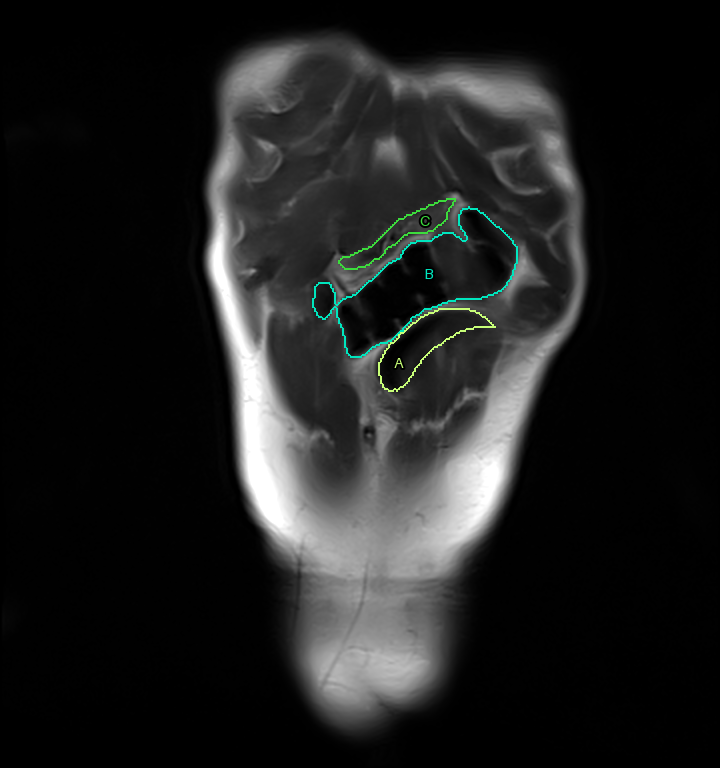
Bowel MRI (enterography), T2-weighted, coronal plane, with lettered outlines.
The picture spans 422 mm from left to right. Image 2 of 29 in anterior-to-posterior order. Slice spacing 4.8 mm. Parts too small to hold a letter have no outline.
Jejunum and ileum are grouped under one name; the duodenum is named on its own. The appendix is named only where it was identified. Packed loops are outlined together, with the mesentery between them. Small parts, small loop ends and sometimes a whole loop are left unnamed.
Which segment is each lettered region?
A: sigmoid colon
B: transverse colon
C: stomach